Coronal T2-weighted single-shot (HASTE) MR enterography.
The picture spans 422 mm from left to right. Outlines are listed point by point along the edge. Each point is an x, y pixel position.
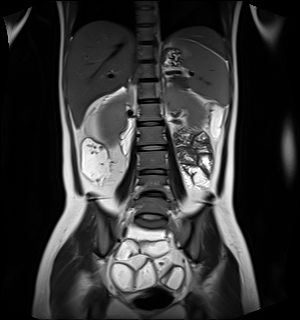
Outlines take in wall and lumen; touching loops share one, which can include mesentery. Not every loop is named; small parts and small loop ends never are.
Seen on this image: the stomach, the duodenum on the patient's right, the small bowel on both sides of the midline, the ascending colon on the patient's right, the descending colon on the patient's left, the sigmoid colon and the rectum.
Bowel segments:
- Stomach: outline (169, 47) (177, 48) (181, 51) (182, 66) (173, 68) (166, 68) (163, 66) (163, 51)
- Duodenum: outline (121, 86) (126, 86) (126, 91) (113, 96) (108, 101) (103, 103) (103, 100) (106, 96) (113, 93); outline (128, 119) (130, 120) (131, 123) (131, 132) (128, 151) (127, 154) (125, 155) (122, 152) (119, 144) (119, 134) (128, 127)
- Small bowel: outline (132, 227) (137, 227) (147, 231) (163, 230) (166, 234) (165, 239) (168, 242) (168, 249) (172, 250) (173, 261) (167, 269) (163, 271) (154, 284) (140, 289) (137, 292) (127, 293) (120, 290) (115, 285) (110, 276) (110, 270) (112, 264) (116, 261) (114, 256) (118, 247) (127, 237) (127, 233); outline (186, 125) (199, 126) (208, 135) (210, 141) (210, 152) (214, 162) (210, 171) (204, 172) (209, 183) (208, 186) (202, 187) (200, 189) (196, 189) (194, 187) (189, 188) (185, 184) (176, 155) (173, 134)
- Ascending colon: outline (85, 137) (91, 137) (102, 143) (108, 150) (110, 157) (110, 173) (104, 179) (102, 184) (93, 183) (81, 171) (80, 143)
- Descending colon: outline (212, 101) (218, 103) (225, 109) (220, 135) (215, 140) (212, 137) (209, 130) (209, 103)
- Sigmoid colon: outline (173, 264) (179, 265) (184, 268) (186, 274) (182, 286) (174, 290) (174, 288) (169, 287) (161, 282) (164, 273)
- Rectum: outline (153, 286) (164, 287) (172, 294) (172, 301) (163, 308) (153, 310) (141, 308) (132, 302) (134, 298) (143, 295) (148, 288)